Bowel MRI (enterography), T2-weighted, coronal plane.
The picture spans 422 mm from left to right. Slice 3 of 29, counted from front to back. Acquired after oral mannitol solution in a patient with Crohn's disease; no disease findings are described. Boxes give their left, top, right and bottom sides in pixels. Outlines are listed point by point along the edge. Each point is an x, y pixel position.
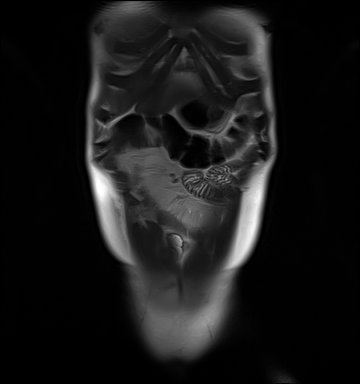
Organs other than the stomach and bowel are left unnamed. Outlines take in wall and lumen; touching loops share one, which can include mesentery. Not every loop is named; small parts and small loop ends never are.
This slice shows the stomach, the small intestine (jejunum and ileum) on both sides of the midline and the transverse colon on both sides of the midline.
The stomach is seen at box left=176, top=97, right=232, bottom=132.
The small intestine (jejunum and ileum) lies in 3 separate regions: outline (139, 188) (144, 188) (146, 190) (159, 209) (169, 213) (180, 223) (183, 223) (184, 228) (188, 232) (188, 236) (185, 237) (179, 227) (171, 227) (158, 223) (152, 215) (146, 217) (140, 216) (137, 219) (129, 217) (126, 211) (126, 204) (130, 197) (139, 197) (136, 193); box left=167, top=233, right=183, bottom=246; box left=181, top=157, right=251, bottom=208.
The transverse colon occupies outline (130, 113) (136, 113) (141, 117) (145, 127) (144, 136) (148, 140) (160, 137) (161, 133) (147, 122) (147, 118) (161, 118) (167, 114) (172, 116) (190, 136) (200, 136) (211, 142) (216, 140) (220, 144) (225, 137) (227, 129) (234, 122) (235, 117) (245, 114) (250, 121) (250, 136) (246, 143) (224, 162) (202, 170) (190, 170) (183, 167) (177, 161) (169, 157) (167, 150) (163, 146) (148, 146) (137, 149) (130, 141) (120, 150) (103, 149) (99, 143) (111, 139) (112, 126).